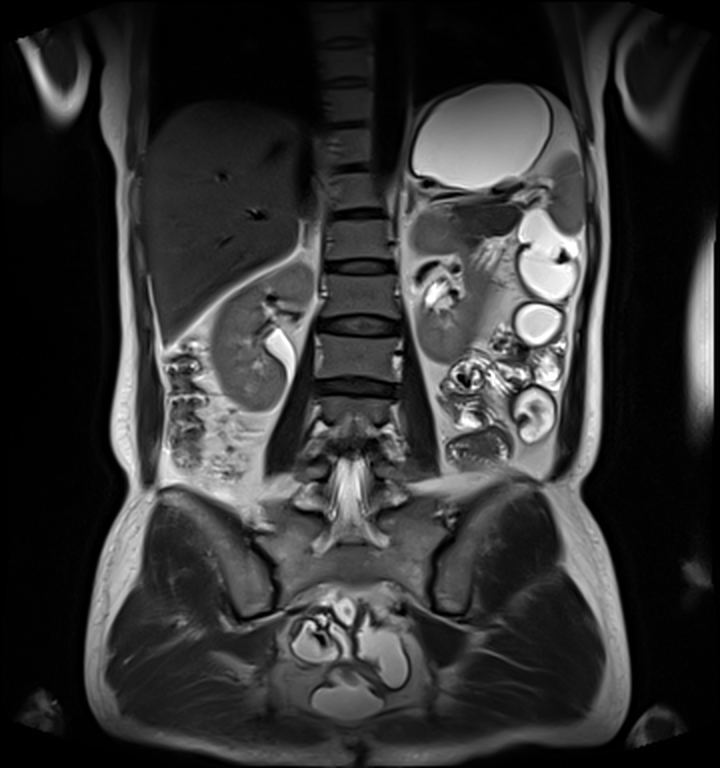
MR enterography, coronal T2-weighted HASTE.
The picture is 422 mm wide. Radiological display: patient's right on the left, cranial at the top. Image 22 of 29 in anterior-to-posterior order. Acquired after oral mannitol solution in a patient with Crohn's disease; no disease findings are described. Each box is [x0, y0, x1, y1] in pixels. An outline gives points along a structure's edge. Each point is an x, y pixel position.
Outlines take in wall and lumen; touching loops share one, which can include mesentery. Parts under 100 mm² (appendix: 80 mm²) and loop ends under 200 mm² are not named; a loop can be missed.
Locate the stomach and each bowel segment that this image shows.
The stomach occupies box [408, 80, 553, 193].
The small intestine (jejunum and ileum) lies in 2 separate regions: box [290, 590, 367, 665]; outline 500,322 509,326 526,358 565,340 561,385 552,391 539,383 526,383 512,391 499,410 513,440 511,457 483,469 462,471 446,455 446,444 458,432 452,416 440,403 440,382 448,368 474,344 483,342.
The ascending colon is seen at box [164, 334, 209, 471].
Descending colon, 2 separate parts: box [506, 384, 557, 445]; box [510, 206, 579, 349].
The sigmoid colon is seen at outline 366,608 371,608 380,620 397,628 401,639 382,647 373,659 358,659 354,657 352,632.
Rectum: outline 396,640 403,642 409,654 411,677 403,689 385,694 385,709 379,715 357,725 340,725 308,707 310,692 332,664 353,662 356,658 373,660 382,648.